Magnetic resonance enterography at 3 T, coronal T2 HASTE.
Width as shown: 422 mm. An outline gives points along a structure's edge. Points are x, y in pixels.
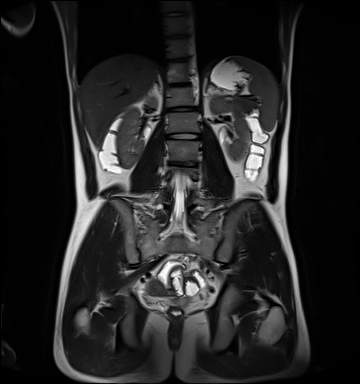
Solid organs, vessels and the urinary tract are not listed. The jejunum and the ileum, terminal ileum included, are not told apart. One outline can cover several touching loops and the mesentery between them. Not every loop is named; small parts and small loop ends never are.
This slice shows the stomach on the left side, the small intestine on both sides, the ascending colon on the right side, the descending colon on the left side, the sigmoid colon and the rectum.
The stomach occupies outline 225,58 233,58 250,74 248,83 245,86 240,87 237,90 227,90 211,83 209,73 212,67.
Small intestine: outline 173,268 182,269 182,273 185,277 191,270 196,269 204,278 205,285 201,287 196,295 192,298 187,298 184,296 149,295 147,293 147,285 152,280 157,280 166,289 168,288 171,282 169,273.
The ascending colon lies at outline 116,120 117,122 119,121 115,133 116,146 120,165 123,169 119,174 103,170 100,166 97,155 106,133.
The descending colon is seen at outline 253,112 257,112 259,124 261,128 268,134 269,137 268,140 262,145 265,149 265,153 259,174 254,181 249,181 243,173 244,162 252,142 250,129 245,120 245,117.
The sigmoid colon is seen at outline 169,260 181,260 184,262 185,266 183,269 173,267 170,269 168,274 158,271.
The rectum occupies outline 171,306 179,306 183,310 183,315 178,318 170,316 167,311.